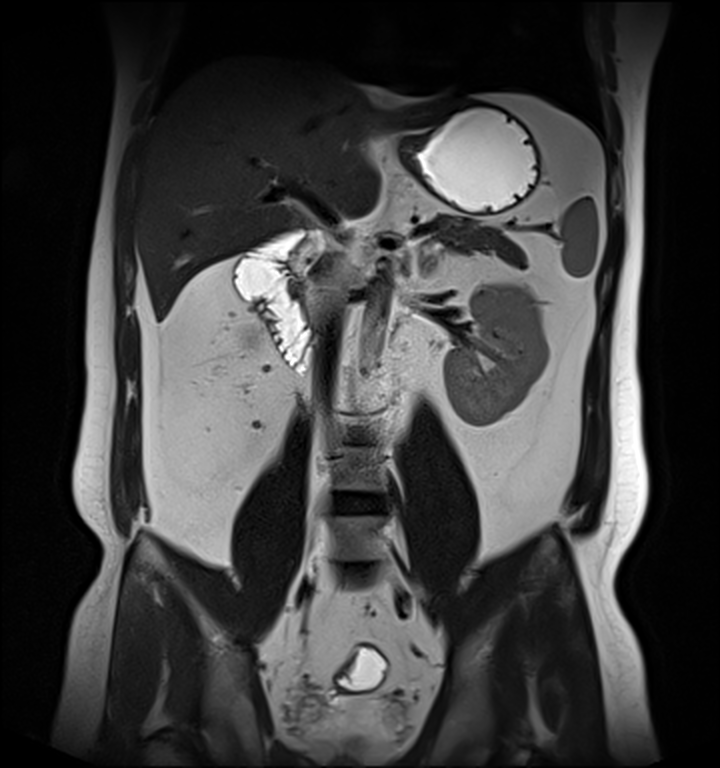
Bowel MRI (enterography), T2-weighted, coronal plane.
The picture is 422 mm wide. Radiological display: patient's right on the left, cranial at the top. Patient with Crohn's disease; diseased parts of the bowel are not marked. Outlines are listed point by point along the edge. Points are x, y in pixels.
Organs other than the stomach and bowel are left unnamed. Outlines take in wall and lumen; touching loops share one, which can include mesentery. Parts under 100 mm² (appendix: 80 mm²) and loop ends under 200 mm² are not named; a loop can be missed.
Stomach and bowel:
- Stomach: outline (470, 102) (489, 102) (505, 108) (529, 128) (541, 152) (537, 187) (527, 199) (503, 213) (470, 215) (442, 203) (422, 187) (400, 159) (404, 138) (431, 130) (448, 114)
- Duodenum: outline (296, 228) (305, 230) (305, 239) (289, 258) (291, 275) (287, 289) (307, 310) (317, 336) (307, 375) (294, 373) (280, 359) (266, 324) (247, 301) (240, 299) (232, 285) (232, 268) (240, 256)
- Sigmoid colon: outline (358, 642) (369, 642) (383, 650) (391, 667) (385, 683) (373, 693) (342, 695) (334, 689) (332, 678)
- Rectum: outline (350, 736) (359, 736) (365, 742) (363, 767) (328, 767) (330, 760) (346, 755) (344, 744)